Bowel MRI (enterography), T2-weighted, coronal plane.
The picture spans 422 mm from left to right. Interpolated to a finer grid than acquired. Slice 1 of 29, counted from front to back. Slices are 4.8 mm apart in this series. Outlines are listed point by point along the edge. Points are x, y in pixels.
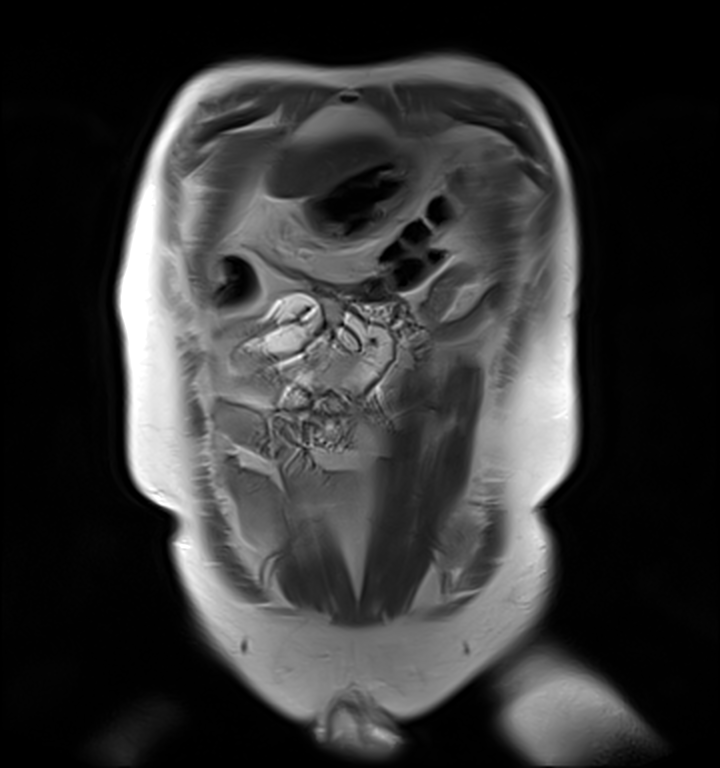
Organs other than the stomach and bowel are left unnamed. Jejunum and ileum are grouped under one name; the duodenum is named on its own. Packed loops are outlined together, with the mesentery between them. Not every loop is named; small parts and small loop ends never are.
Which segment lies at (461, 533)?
Sigmoid colon.
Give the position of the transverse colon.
Outline (432, 192) (440, 196) (445, 194) (461, 214) (433, 244) (440, 252) (449, 252) (451, 257) (405, 295) (372, 295) (355, 301) (316, 297) (295, 277) (280, 275) (268, 265) (271, 260) (282, 268) (293, 268) (332, 284) (345, 284) (370, 272) (379, 272) (380, 254) (396, 241) (408, 222) (418, 219) (422, 202).
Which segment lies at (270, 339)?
Small intestine.
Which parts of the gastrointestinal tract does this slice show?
This slice shows the stomach, the small intestine on both sides, the transverse colon on both sides and the sigmoid colon on the left side.